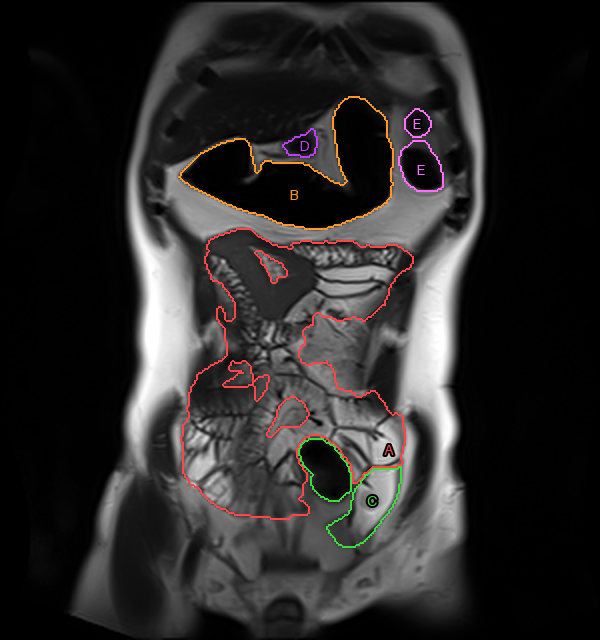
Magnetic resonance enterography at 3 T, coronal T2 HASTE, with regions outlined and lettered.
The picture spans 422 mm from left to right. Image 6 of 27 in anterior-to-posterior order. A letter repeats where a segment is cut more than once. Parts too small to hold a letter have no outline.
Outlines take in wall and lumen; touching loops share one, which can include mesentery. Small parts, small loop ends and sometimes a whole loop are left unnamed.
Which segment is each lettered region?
A: small intestine
B: transverse colon
C: sigmoid colon
D: stomach
E: descending colon